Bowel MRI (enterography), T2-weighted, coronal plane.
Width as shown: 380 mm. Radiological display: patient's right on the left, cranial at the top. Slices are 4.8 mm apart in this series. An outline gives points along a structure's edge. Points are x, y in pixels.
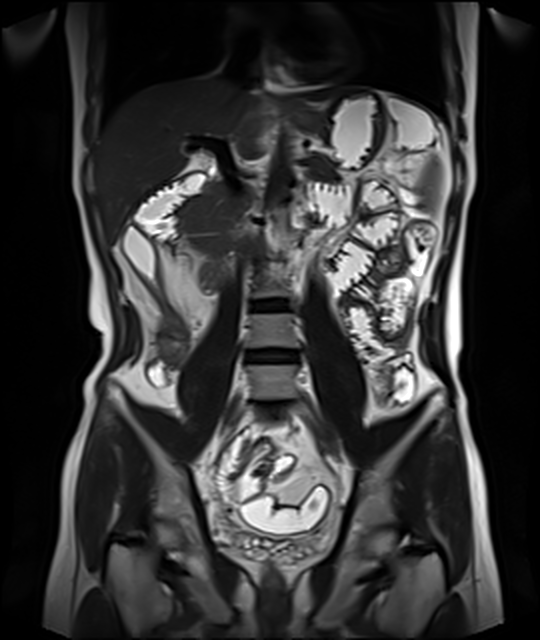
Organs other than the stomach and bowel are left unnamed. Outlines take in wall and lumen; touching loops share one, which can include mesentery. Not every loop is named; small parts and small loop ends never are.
This slice shows the stomach on the patient's left, the duodenum on the patient's right, the small bowel on both sides of the midline, the cecum on the patient's right, the ascending colon on the patient's right, the transverse colon on the patient's left, the descending colon on the patient's left and the sigmoid colon on both sides of the midline.
{"stomach": "outline 360,90 375,92 385,104 385,137 373,159 363,169 344,171 326,155 322,141 326,114 336,100", "duodenum": "outline 190,170 205,170 209,179 201,193 179,210 179,227 191,244 186,257 172,255 165,247 156,245 132,223 132,216 150,194", "small bowel": "outline 148,358 159,358 169,368 169,389 156,389 144,379 144,362; outline 212,268 217,276 217,287 215,293 206,295 200,289 200,276 205,276; outline 246,426 253,426 259,433 253,438 251,451 233,472 233,479 225,488 229,499 224,499 214,483 212,472 218,454 234,434; outline 368,178 383,182 397,196 401,210 401,243 417,288 407,347 385,364 387,379 379,393 370,389 368,370 348,339 336,300 322,275 324,260 336,253 350,226 326,229 318,219 324,214 317,211 303,212 303,227 286,223 286,212 292,207 294,190 303,190 308,184 355,184", "cecum": "outline 172,338 187,342 187,353 177,371 172,371 160,361 160,344", "ascending colon": "outline 128,224 137,226 157,246 165,282 165,297 170,306 177,308 177,313 185,318 193,332 189,341 177,337 163,343 154,341 154,332 160,323 162,312 156,298 122,253 120,240", "transverse colon": "outline 396,98 423,108 427,115 394,123 388,113 388,104", "descending colon": "outline 404,352 411,354 411,361 419,372 419,387 409,407 390,409 376,401 376,394 392,381 391,377 388,379 386,364; outline 428,114 439,128 439,141 427,154 415,193 419,196 417,209 435,224 437,237 429,265 418,277 410,271 408,254 402,243 402,230 410,218 400,207 396,180 384,171 382,164 396,153 394,124", "sigmoid colon": "outline 260,432 271,438 280,454 282,450 289,450 299,460 299,467 281,487 265,484 265,491 273,494 280,504 299,504 316,484 325,484 331,490 329,511 315,529 299,535 268,535 252,529 240,519 238,504 230,499 226,488 234,479 234,472 252,451 254,438"}